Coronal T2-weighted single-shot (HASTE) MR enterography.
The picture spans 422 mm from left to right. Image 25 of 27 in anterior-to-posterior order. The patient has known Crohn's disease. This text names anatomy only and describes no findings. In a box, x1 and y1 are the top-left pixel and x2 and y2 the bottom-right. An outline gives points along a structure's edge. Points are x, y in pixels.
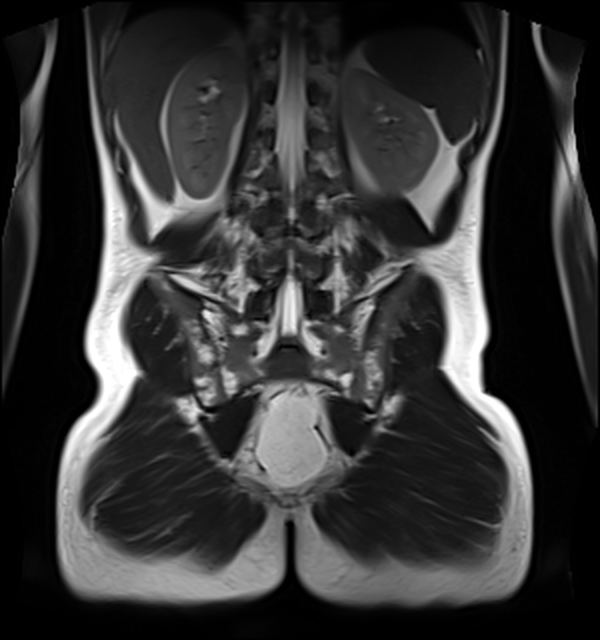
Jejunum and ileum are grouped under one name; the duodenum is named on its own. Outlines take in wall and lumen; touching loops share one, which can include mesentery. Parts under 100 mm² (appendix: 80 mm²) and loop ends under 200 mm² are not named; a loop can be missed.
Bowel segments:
- Rectum: box x1=254 y1=386 x2=329 y2=489